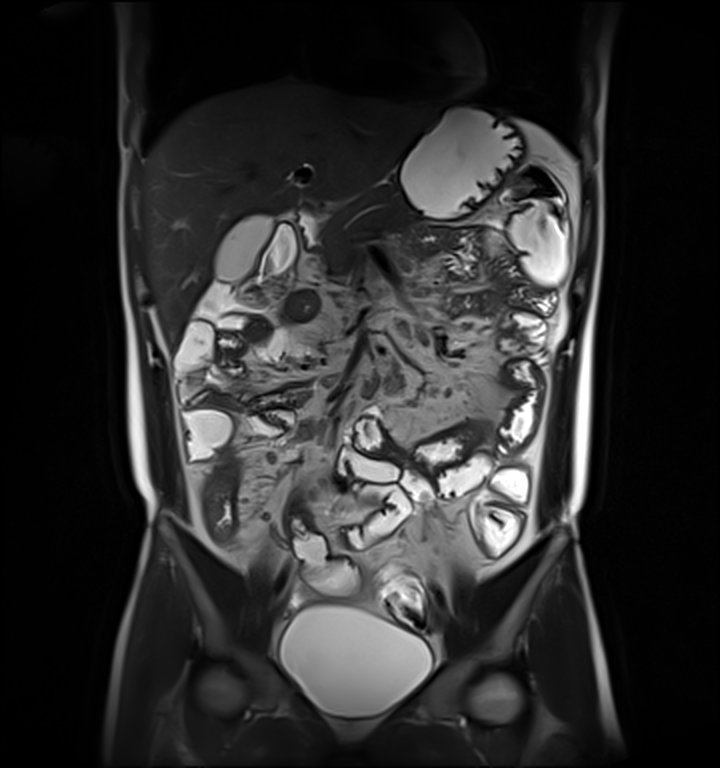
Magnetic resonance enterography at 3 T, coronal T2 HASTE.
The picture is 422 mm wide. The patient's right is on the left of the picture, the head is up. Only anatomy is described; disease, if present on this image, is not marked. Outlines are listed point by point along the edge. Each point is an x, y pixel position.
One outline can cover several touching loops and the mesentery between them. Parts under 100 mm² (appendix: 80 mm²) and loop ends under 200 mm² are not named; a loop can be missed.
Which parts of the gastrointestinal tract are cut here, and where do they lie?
This slice shows the stomach on the patient's left, the duodenum on the patient's right, the jejunum/ileum on both sides of the midline, the cecum on the patient's right, the ascending colon on the patient's right, the transverse colon on both sides of the midline, the descending colon on the patient's left and the sigmoid colon.
The stomach is seen at outline (458, 102) (485, 106) (517, 124) (527, 140) (527, 157) (509, 185) (473, 215) (459, 221) (430, 221) (408, 205) (396, 172) (416, 138) (446, 106).
The duodenum is seen at outline (300, 206) (309, 206) (321, 216) (317, 243) (313, 247) (304, 243) (300, 228) (294, 221).
The jejunum/ileum appears in 4 parts: outline (300, 288) (311, 288) (319, 294) (321, 311) (309, 323) (288, 325) (287, 329) (295, 343) (309, 348) (311, 355) (276, 359) (275, 369) (254, 365) (247, 380) (254, 392) (265, 392) (290, 380) (313, 380) (313, 393) (299, 410) (299, 419) (317, 420) (321, 433) (301, 444) (301, 461) (295, 467) (278, 471) (266, 459) (270, 446) (248, 435) (244, 418) (237, 411) (215, 401) (182, 405) (174, 388) (208, 365) (214, 355) (216, 332) (239, 332) (248, 316) (254, 314) (277, 322) (276, 312) (284, 298); outline (226, 446) (237, 448) (243, 456) (241, 509) (235, 535) (227, 543) (216, 545) (206, 537) (200, 521) (202, 476); outline (294, 486) (313, 492) (309, 507) (315, 527) (327, 536) (333, 551) (349, 558) (359, 572) (359, 589) (345, 599) (328, 599) (300, 577) (304, 560) (292, 555) (282, 533) (282, 510); outline (432, 224) (479, 224) (492, 244) (503, 242) (515, 254) (521, 273) (536, 288) (557, 290) (559, 305) (549, 318) (547, 347) (551, 361) (539, 427) (529, 447) (498, 465) (481, 489) (453, 501) (438, 501) (408, 517) (389, 539) (365, 551) (348, 551) (338, 543) (336, 532) (342, 524) (359, 522) (368, 508) (349, 493) (338, 493) (330, 476) (344, 434) (368, 406) (381, 408) (383, 425) (398, 444) (407, 448) (466, 418) (497, 424) (510, 399) (498, 383) (504, 356) (494, 345) (494, 322) (471, 315) (452, 319) (444, 309) (450, 286) (444, 281) (440, 260) (418, 259) (406, 245) (406, 240), minus the area inside outline (478, 282) (483, 282) (483, 287) (480, 287) (479, 289) (468, 289) (467, 291) (460, 291) (459, 289) (456, 289) (458, 286) (469, 286) (470, 284) (477, 284).
The cecum lies at outline (184, 442) (187, 442) (192, 446) (199, 446) (200, 448) (211, 450) (212, 452) (221, 451) (209, 461) (204, 461) (203, 463) (188, 463) (186, 461) (186, 456) (184, 455).
Ascending colon, 3 separate parts: outline (196, 322) (209, 324) (215, 332) (213, 355) (207, 365) (174, 387) (172, 356) (186, 339) (186, 326); outline (204, 402) (215, 402) (225, 408) (237, 422) (231, 443) (219, 451) (192, 445) (182, 439) (178, 417) (180, 408) (199, 406); outline (276, 224) (295, 232) (299, 249) (291, 269) (283, 277) (272, 279) (262, 271) (260, 260).
The transverse colon appears in 2 parts: outline (264, 244) (259, 267) (272, 280) (283, 278) (292, 269) (299, 250) (295, 273) (283, 293) (269, 307) (252, 311) (239, 331) (214, 331) (209, 323) (194, 319) (196, 302) (206, 286) (212, 280) (239, 282) (254, 267); outline (528, 164) (543, 166) (551, 174) (551, 179) (516, 193) (502, 207) (498, 203) (498, 194).
The descending colon lies in 2 separate regions: outline (518, 462) (531, 470) (529, 501) (519, 508) (525, 514) (525, 527) (519, 541) (505, 555) (488, 559) (468, 533) (466, 510) (500, 466); outline (552, 178) (567, 192) (573, 237) (571, 269) (565, 283) (557, 289) (546, 289) (524, 275) (514, 248) (504, 237) (504, 216) (516, 194).
The sigmoid colon lies at outline (392, 560) (405, 564) (431, 590) (433, 607) (429, 633) (400, 625) (376, 599) (370, 576).